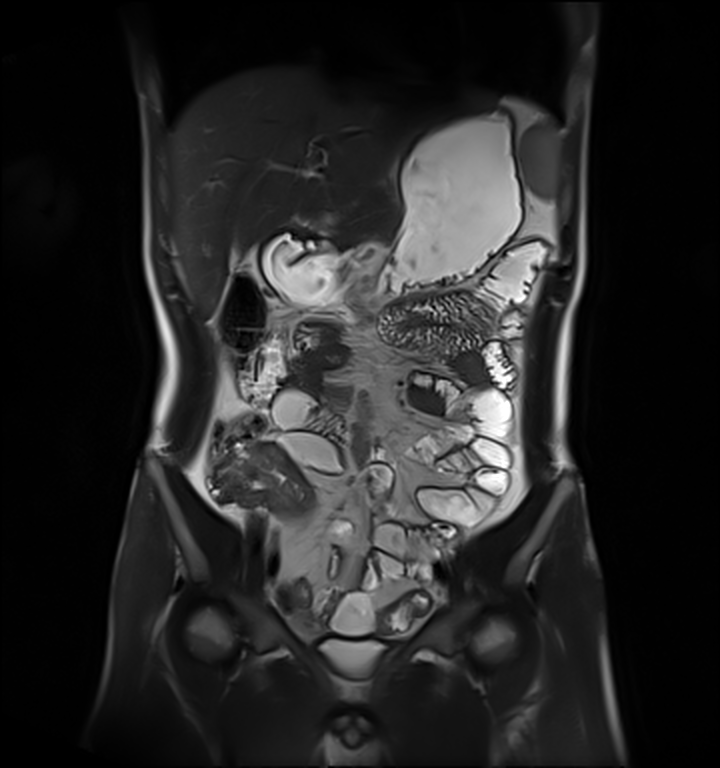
Bowel MRI (enterography), T2-weighted, coronal plane.
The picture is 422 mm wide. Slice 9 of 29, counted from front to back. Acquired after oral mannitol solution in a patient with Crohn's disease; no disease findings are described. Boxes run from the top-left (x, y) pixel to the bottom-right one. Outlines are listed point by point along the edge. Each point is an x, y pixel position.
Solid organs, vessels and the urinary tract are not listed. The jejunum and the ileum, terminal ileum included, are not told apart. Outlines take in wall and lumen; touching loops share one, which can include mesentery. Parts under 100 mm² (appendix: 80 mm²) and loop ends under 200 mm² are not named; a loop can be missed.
The slice passes through the stomach on both sides of the midline, the small intestine on both sides of the midline, the cecum on the patient's right, the ascending colon on the patient's right, the transverse colon on both sides of the midline and the sigmoid colon on the patient's left.
The stomach lies in 2 separate regions: box (256, 226) to (357, 313); box (376, 108) to (525, 299).
The small intestine lies in 3 separate regions: outline 308,318 337,322 341,341 349,348 343,383 351,388 351,395 347,403 335,406 347,422 349,441 343,446 345,469 339,475 297,466 317,494 317,511 299,525 288,525 265,505 244,507 233,499 218,501 218,476 230,473 230,466 244,451 246,442 278,443 278,430 268,410 292,377 298,359 292,334; outline 376,444 383,446 385,457 395,466 395,485 385,499 388,504 397,504 399,517 418,524 425,518 461,531 452,533 449,543 435,544 439,555 431,562 429,583 410,575 405,579 382,579 371,590 380,608 404,594 422,588 427,592 431,607 416,613 413,625 403,635 330,633 312,615 309,605 298,605 291,613 284,613 274,601 274,592 278,586 297,584 298,576 309,582 312,596 324,588 344,594 356,591 362,558 370,545 366,531 368,500 358,493 356,478 372,461 370,450; box (376, 288) to (527, 495).
Cecum: outline 232,440 245,440 245,447 233,465 217,476 217,499 214,501 202,483 206,452 210,444.
The ascending colon is seen at box (212, 412) to (267, 443).
The transverse colon lies in 2 separate regions: outline 242,270 249,272 265,292 267,325 293,336 297,348 291,377 267,411 260,411 238,395 216,329 218,310 230,278; outline 530,236 547,240 551,253 531,286 527,301 521,307 498,311 478,299 472,293 478,280 508,246.
Sigmoid colon: box (414, 482) to (501, 529).